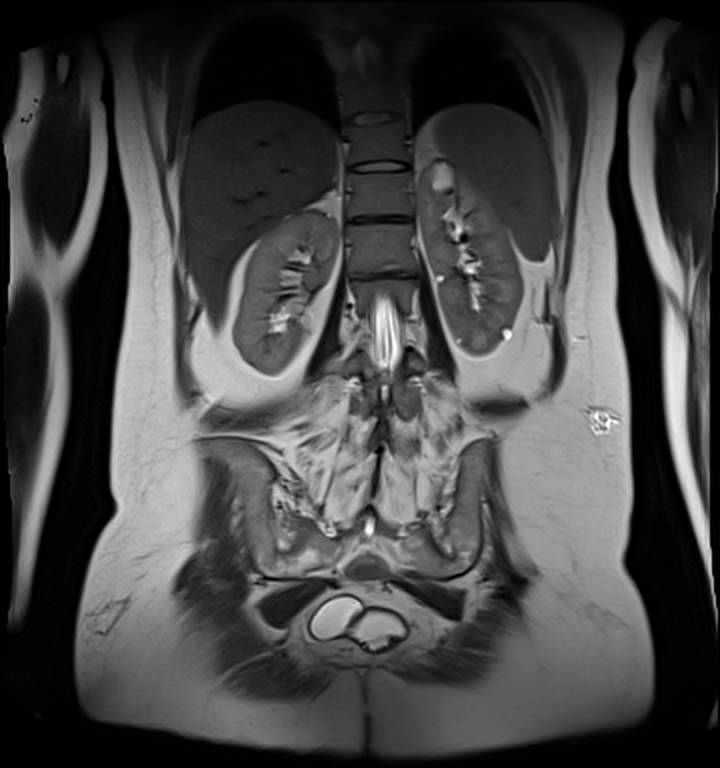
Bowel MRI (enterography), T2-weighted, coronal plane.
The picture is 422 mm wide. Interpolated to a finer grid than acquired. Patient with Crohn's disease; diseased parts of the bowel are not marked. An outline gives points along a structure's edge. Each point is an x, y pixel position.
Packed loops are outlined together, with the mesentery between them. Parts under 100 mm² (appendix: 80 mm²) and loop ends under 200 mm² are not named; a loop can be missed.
Rectum: outline 336,594 353,594 366,606 399,612 409,626 409,635 385,653 368,653 347,637 331,641 312,639 306,629 310,614.